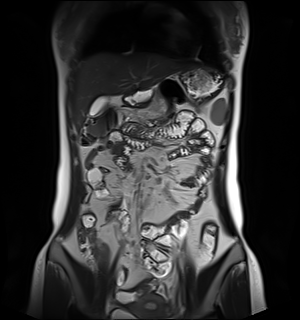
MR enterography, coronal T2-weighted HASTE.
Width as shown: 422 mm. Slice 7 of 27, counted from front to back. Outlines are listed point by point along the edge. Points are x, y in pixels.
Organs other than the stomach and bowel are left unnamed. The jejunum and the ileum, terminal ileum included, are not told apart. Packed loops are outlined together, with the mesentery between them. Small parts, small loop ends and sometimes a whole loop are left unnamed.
The stomach appears in 2 parts: outline (149, 88) (155, 89) (155, 90) (150, 101) (145, 106) (131, 107) (126, 105) (122, 101) (122, 97) (124, 95) (130, 94) (139, 89); outline (204, 67) (211, 68) (221, 74) (225, 78) (226, 83) (224, 88) (215, 96) (201, 101) (196, 101) (184, 89) (179, 79) (179, 75) (194, 68).
The small intestine (jejunum and ileum) lies in 5 separate regions: outline (88, 211) (91, 211) (96, 216) (96, 222) (94, 226) (84, 227) (84, 223) (80, 220) (80, 218) (82, 214); outline (180, 110) (192, 111) (197, 117) (201, 118) (205, 122) (207, 129) (213, 134) (215, 139) (215, 144) (211, 151) (211, 175) (206, 183) (207, 196) (202, 201) (199, 210) (195, 214) (191, 215) (187, 220) (188, 229) (183, 239) (179, 242) (178, 247) (171, 251) (172, 270) (163, 278) (155, 279) (155, 287) (153, 289) (148, 289) (146, 292) (130, 303) (120, 303) (116, 298) (120, 288) (130, 287) (137, 281) (146, 277) (153, 278) (144, 266) (145, 258) (143, 257) (142, 259) (140, 255) (139, 242) (142, 238) (140, 234) (141, 225) (144, 222) (159, 224) (177, 211) (186, 210) (198, 198) (197, 193) (199, 186) (183, 186) (180, 184) (180, 182) (189, 176) (195, 175) (197, 168) (202, 165) (200, 160) (201, 155) (195, 152) (186, 156) (168, 160) (167, 154) (180, 146) (185, 146) (186, 141) (189, 137) (187, 135) (176, 139) (160, 137) (154, 139) (153, 144) (143, 151) (133, 150) (129, 156) (129, 162) (132, 165) (133, 171) (126, 173) (114, 163) (113, 155) (106, 147) (97, 153) (92, 162) (95, 167) (101, 166) (109, 170) (109, 172) (104, 175) (103, 179) (105, 186) (109, 191) (109, 195) (100, 199) (92, 193) (88, 203) (84, 203) (82, 201) (86, 194) (85, 184) (87, 170) (84, 165) (85, 159) (93, 148) (100, 145) (105, 146) (110, 132) (119, 129) (123, 124) (136, 122) (143, 126) (147, 120) (153, 119) (158, 119) (163, 124) (166, 124) (175, 118); outline (99, 239) (103, 244) (107, 244) (110, 247) (110, 262) (104, 270) (99, 267) (97, 258) (95, 257) (92, 251) (93, 247); outline (117, 208) (127, 210) (130, 216) (129, 228) (124, 233) (121, 231) (120, 223) (116, 219) (107, 220) (106, 218) (109, 210) (114, 210); outline (122, 265) (124, 265) (127, 269) (126, 281) (124, 284) (118, 285) (115, 279) (122, 269).
The cecum occupies outline (78, 237) (81, 239) (89, 239) (91, 241) (93, 239) (94, 240) (94, 243) (90, 251) (91, 255) (89, 257) (84, 257) (79, 253).
Ascending colon: outline (91, 227) (94, 227) (97, 230) (97, 235) (93, 237) (91, 240) (89, 238) (81, 238) (77, 235) (77, 232) (81, 228) (84, 228) (86, 230).
The transverse colon appears in 2 parts: outline (108, 104) (115, 107) (124, 115) (131, 116) (130, 120) (123, 123) (119, 128) (111, 130) (104, 138) (97, 139) (87, 146) (81, 145) (79, 143) (79, 138) (86, 119) (97, 115); outline (168, 77) (177, 82) (178, 85) (190, 100) (194, 99) (197, 104) (201, 106) (199, 112) (197, 112) (194, 107) (190, 104) (176, 103) (176, 114) (174, 118) (171, 120) (169, 119) (165, 123) (162, 122) (161, 118) (165, 114) (165, 103) (162, 97) (163, 95) (158, 87) (158, 84).
The descending colon lies at outline (211, 220) (213, 220) (215, 224) (219, 227) (219, 234) (216, 238) (203, 238) (201, 236) (203, 223) (205, 221).
Sigmoid colon, 2 separate parts: outline (158, 283) (164, 284) (167, 294) (169, 295) (169, 301) (163, 299) (163, 297) (156, 292) (155, 288) (156, 284); outline (200, 234) (200, 236) (206, 240) (210, 240) (212, 238) (216, 239) (218, 237) (218, 238) (216, 250) (211, 260) (204, 265) (199, 266) (197, 264) (197, 259) (200, 254).